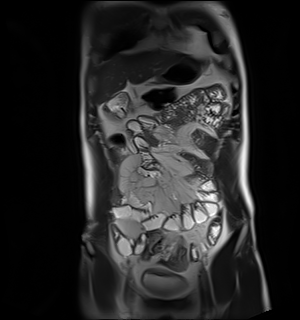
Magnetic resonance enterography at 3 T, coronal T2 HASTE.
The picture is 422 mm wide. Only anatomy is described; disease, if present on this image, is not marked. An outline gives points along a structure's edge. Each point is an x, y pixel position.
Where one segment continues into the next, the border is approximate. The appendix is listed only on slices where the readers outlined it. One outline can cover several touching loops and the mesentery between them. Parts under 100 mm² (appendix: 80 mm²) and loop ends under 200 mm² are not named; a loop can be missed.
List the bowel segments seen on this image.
Seen on this image: the stomach, the small bowel on both sides of the midline, the ascending colon on the patient's right, the transverse colon and the sigmoid colon.
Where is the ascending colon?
Outline 118,92 120,100 120,107 125,113 125,117 119,122 114,122 103,112 102,107.
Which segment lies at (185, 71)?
Stomach.
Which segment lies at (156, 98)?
Transverse colon.
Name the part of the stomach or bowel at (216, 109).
Small bowel.
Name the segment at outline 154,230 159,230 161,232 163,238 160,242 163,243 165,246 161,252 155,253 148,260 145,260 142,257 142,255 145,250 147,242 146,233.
Sigmoid colon.